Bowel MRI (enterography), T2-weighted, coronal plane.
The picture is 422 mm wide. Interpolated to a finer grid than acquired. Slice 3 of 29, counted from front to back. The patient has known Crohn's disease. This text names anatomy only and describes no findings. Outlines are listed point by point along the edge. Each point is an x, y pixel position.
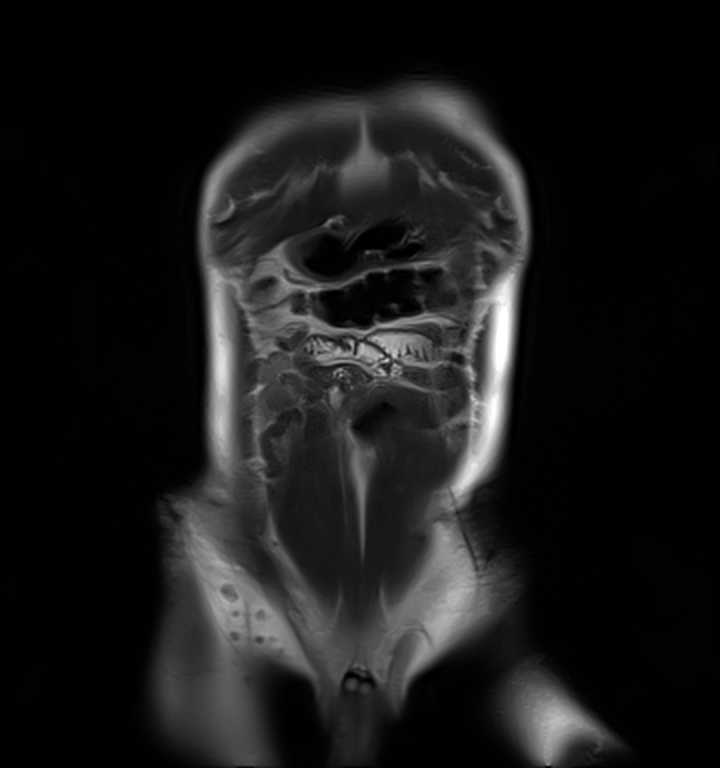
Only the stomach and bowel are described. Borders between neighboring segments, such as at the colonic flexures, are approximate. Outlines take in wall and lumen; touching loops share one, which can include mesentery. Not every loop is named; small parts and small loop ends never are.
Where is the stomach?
Outline 438,196 457,198 467,219 441,249 423,259 368,267 339,281 312,279 300,273 288,259 290,244 310,232 333,230 351,234 384,218 411,212 416,202.
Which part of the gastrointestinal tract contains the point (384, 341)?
Small intestine.
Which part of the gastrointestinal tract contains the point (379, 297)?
Transverse colon.
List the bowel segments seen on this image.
The slice passes through the stomach on both sides, the small intestine on both sides and the transverse colon on both sides.